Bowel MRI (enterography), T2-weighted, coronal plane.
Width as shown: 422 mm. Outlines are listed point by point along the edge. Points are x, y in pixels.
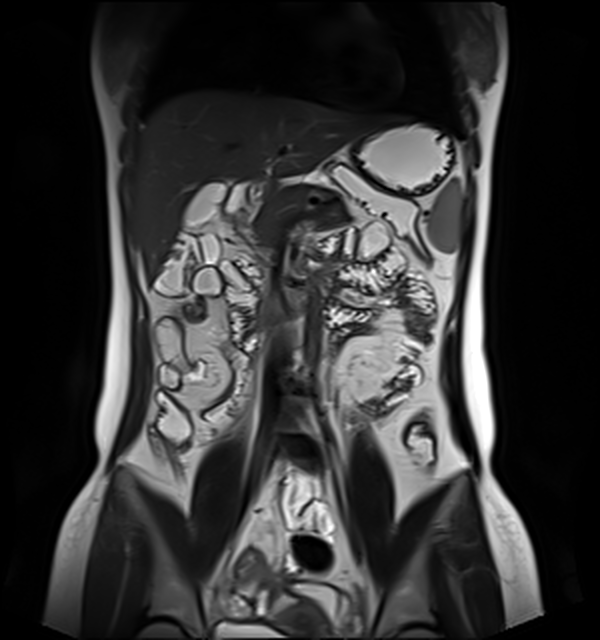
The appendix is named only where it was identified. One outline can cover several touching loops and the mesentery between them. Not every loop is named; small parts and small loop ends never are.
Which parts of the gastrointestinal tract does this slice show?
This slice shows the stomach on the left side, the duodenum on both sides, the small intestine on both sides, the appendix on the right side, the ascending colon on the right side, the transverse colon on both sides, the descending colon on the left side and the sigmoid colon.
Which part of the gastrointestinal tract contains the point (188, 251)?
Transverse colon.
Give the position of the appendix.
Outline 168,444 171,444 175,448 175,455 179,460 179,465 183,472 183,481 181,483 176,481 174,470 170,467 170,458 168,457 168,450 166,449.
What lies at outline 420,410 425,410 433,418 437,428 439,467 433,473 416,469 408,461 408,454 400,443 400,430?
Descending colon.
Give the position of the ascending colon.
Outline 152,428 157,428 161,432 161,437 164,442 166,440 173,440 180,446 182,444 189,444 193,448 193,451 188,451 181,457 178,457 176,455 176,448 171,443 168,443 165,446 167,453 156,455 150,449 150,444 148,443 148,432.
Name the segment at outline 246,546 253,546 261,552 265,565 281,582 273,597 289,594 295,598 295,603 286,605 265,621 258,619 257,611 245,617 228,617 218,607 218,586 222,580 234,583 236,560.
Small intestine.
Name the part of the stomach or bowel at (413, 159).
Stomach.